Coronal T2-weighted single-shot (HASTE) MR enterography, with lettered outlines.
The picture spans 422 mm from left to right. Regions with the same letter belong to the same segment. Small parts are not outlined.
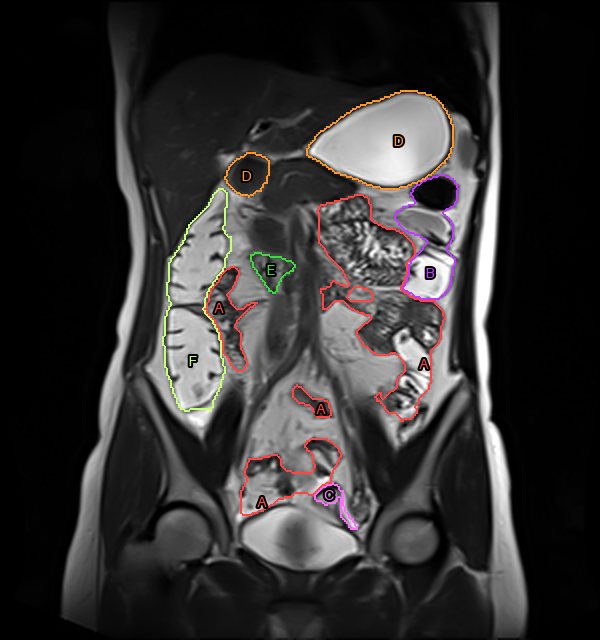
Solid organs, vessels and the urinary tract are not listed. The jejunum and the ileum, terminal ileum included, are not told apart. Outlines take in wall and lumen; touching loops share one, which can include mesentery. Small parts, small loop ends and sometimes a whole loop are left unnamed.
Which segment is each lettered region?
A: small intestine (jejunum and ileum)
B: transverse colon
C: sigmoid colon
D: stomach
E: duodenum
F: ascending colon